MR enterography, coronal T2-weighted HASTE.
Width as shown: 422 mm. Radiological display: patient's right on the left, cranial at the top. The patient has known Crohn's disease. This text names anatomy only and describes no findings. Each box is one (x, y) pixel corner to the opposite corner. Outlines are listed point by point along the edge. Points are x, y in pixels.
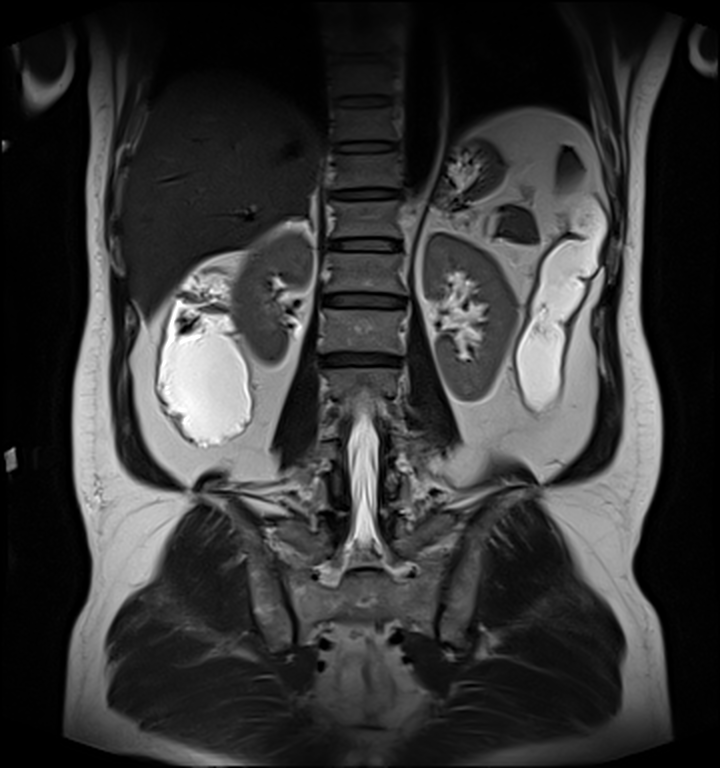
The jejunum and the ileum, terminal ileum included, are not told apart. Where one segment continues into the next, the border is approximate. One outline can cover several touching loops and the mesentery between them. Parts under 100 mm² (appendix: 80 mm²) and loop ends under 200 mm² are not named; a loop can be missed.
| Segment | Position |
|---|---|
| stomach | box (432, 138) to (505, 211) |
| ascending colon | box (154, 272) to (253, 449) |
| descending colon | outline 586,192 595,192 607,212 601,267 571,330 563,393 547,411 532,415 522,407 516,391 512,350 524,321 538,258 564,231 568,214 |
| rectum | box (338, 656) to (371, 707) |